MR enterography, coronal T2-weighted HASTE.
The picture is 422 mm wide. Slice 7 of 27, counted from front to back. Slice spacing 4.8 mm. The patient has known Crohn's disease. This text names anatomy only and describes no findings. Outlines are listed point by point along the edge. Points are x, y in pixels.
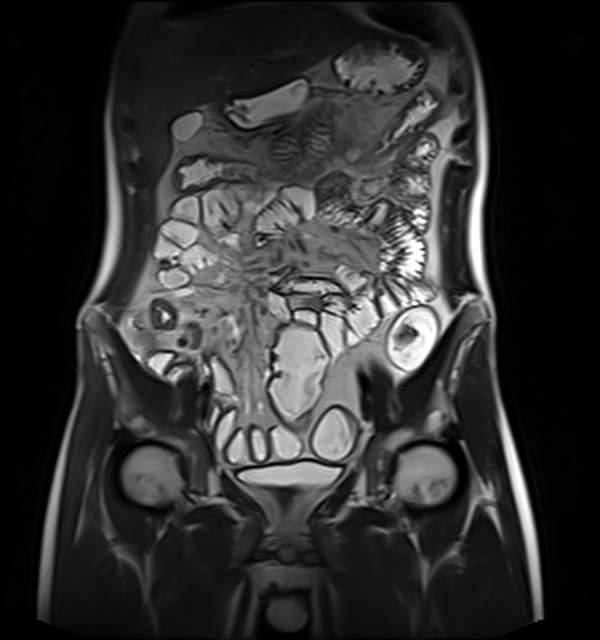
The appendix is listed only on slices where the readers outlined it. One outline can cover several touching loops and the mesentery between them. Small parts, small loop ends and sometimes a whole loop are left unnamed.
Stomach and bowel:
- Stomach: outline (376, 32) (415, 40) (425, 50) (429, 65) (417, 85) (399, 93) (318, 91) (314, 87) (305, 107) (293, 119) (253, 131) (232, 127) (216, 109) (230, 96) (253, 96) (296, 76) (311, 80) (336, 54)
- Jejunum/ileum: outline (152, 350) (175, 350) (192, 360) (197, 360) (202, 352) (219, 354) (233, 374) (235, 393) (239, 398) (237, 425) (269, 430) (281, 424) (299, 438) (299, 455) (291, 459) (272, 457) (259, 463) (226, 461) (222, 450) (214, 443) (212, 432) (206, 429) (206, 418) (214, 399) (210, 382) (200, 381) (195, 375) (188, 375) (175, 385) (160, 379) (140, 361) (140, 356); outline (156, 296) (169, 300) (175, 306) (179, 314) (179, 323) (175, 329) (164, 331) (152, 325) (148, 306) (150, 300); outline (320, 108) (329, 112) (333, 139) (343, 148) (341, 167) (353, 180) (353, 201) (356, 204) (367, 204) (376, 199) (362, 195) (360, 182) (366, 176) (382, 173) (382, 164) (374, 158) (385, 154) (406, 134) (427, 128) (441, 144) (431, 166) (431, 223) (425, 234) (429, 246) (427, 277) (435, 284) (435, 299) (429, 303) (416, 301) (386, 317) (367, 341) (339, 357) (332, 357) (322, 334) (315, 327) (295, 321) (284, 323) (274, 317) (266, 309) (258, 288) (270, 272) (283, 272) (286, 268) (293, 268) (300, 276) (331, 278) (334, 270) (345, 264) (358, 272) (365, 270) (379, 274) (378, 252) (382, 238) (365, 225) (336, 225) (316, 217) (288, 229) (281, 239) (258, 249) (252, 243) (254, 216) (242, 213) (235, 229) (241, 234) (243, 251) (235, 260) (227, 281) (216, 285) (214, 280) (218, 270) (215, 267) (204, 269) (191, 280) (193, 293) (189, 295) (176, 295) (158, 285) (152, 257) (158, 226) (166, 219) (170, 204) (178, 196) (201, 192) (234, 172) (249, 172) (264, 188) (277, 190) (282, 182) (270, 175) (268, 157) (272, 132) (284, 124) (295, 124), excluding the area inside outline (296, 296) (298, 298) (303, 298) (303, 303) (294, 305) (292, 303) (292, 298) (295, 298); outline (190, 320) (201, 326) (201, 343) (195, 349) (180, 345) (182, 326)
- Transverse colon: outline (194, 154) (209, 154) (214, 158) (241, 162) (249, 166) (251, 171) (234, 171) (201, 191) (182, 193) (172, 185) (172, 170) (180, 158); outline (422, 88) (435, 88) (443, 98) (443, 113) (435, 123) (425, 129) (406, 133) (377, 157) (360, 157) (353, 161) (344, 159) (344, 148) (377, 140) (396, 121) (400, 110) (412, 96)
- Descending colon: outline (416, 304) (433, 306) (441, 320) (441, 331) (417, 367) (400, 369) (386, 359) (384, 334) (398, 314)
- Sigmoid colon: outline (288, 322) (315, 328) (331, 354) (323, 391) (307, 418) (307, 425) (295, 433) (280, 423) (266, 395) (266, 382) (272, 375) (268, 367) (270, 348) (278, 328); outline (334, 404) (345, 406) (355, 416) (361, 435) (355, 451) (347, 459) (330, 463) (310, 451) (308, 438) (320, 414)